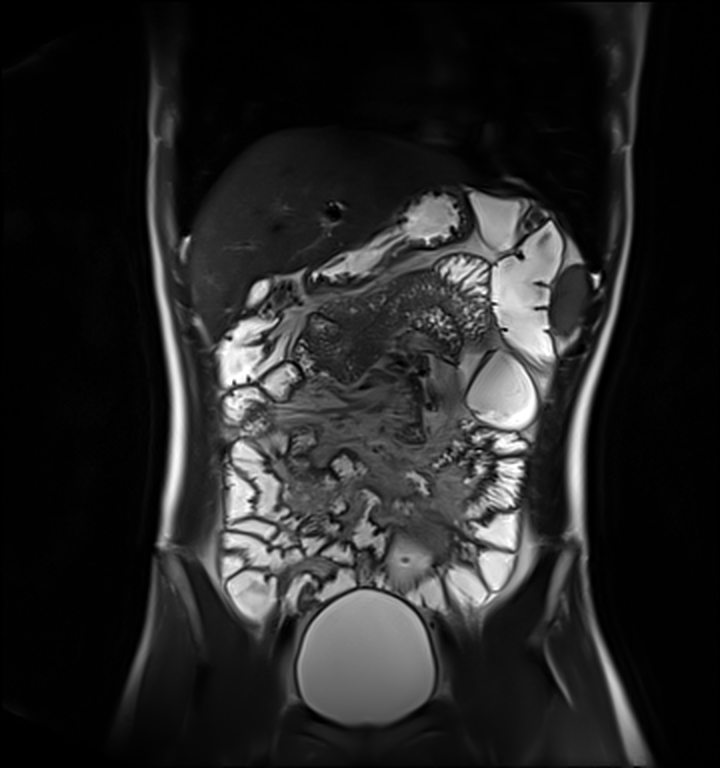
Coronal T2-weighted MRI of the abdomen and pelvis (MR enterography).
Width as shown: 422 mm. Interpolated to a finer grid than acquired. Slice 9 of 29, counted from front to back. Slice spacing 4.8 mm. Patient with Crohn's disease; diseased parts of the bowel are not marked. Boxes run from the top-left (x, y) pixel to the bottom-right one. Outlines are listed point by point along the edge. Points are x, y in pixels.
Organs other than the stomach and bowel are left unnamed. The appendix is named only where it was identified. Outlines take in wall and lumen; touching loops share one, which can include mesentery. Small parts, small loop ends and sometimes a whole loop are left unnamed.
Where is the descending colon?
Outline 548,216 563,232 567,247 563,265 551,284 549,304 557,357 547,369 538,371 502,341 490,311 490,282 494,262 511,254 524,236 541,230.
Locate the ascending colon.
Box (256, 280) to (299, 319).
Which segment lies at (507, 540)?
Small bowel.
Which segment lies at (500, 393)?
Sigmoid colon.
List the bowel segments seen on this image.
The slice passes through the stomach on both sides, the small bowel on both sides, the ascending colon on the right side, the transverse colon on both sides, the descending colon on the left side and the sigmoid colon.